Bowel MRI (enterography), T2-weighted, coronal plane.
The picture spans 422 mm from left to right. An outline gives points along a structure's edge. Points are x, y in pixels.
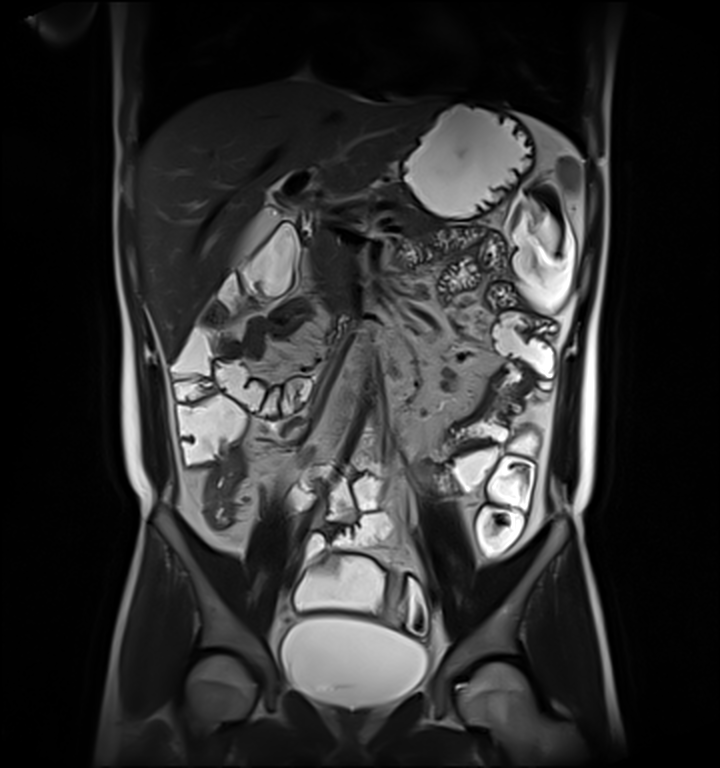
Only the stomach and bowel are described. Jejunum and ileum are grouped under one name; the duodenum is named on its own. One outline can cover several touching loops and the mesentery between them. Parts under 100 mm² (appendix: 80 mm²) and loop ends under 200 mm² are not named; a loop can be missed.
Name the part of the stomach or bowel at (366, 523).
Small intestine.
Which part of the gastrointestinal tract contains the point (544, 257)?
Descending colon.
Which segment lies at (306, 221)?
Duodenum.
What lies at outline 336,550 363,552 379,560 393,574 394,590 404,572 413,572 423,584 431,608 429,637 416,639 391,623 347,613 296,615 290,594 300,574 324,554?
Sigmoid colon.
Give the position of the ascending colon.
Outline 284,220 293,222 301,236 299,273 293,289 265,309 250,311 219,326 219,347 211,362 209,379 249,412 251,423 239,445 232,443 212,455 203,443 176,437 170,366 192,330 210,327 202,316 224,276 249,258 274,226.
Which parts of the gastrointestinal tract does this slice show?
The slice passes through the stomach to the left of the midline, the duodenum on both sides of the midline, the small intestine on both sides of the midline, the cecum to the right of the midline, the ascending colon to the right of the midline, the descending colon to the left of the midline and the sigmoid colon on both sides of the midline.